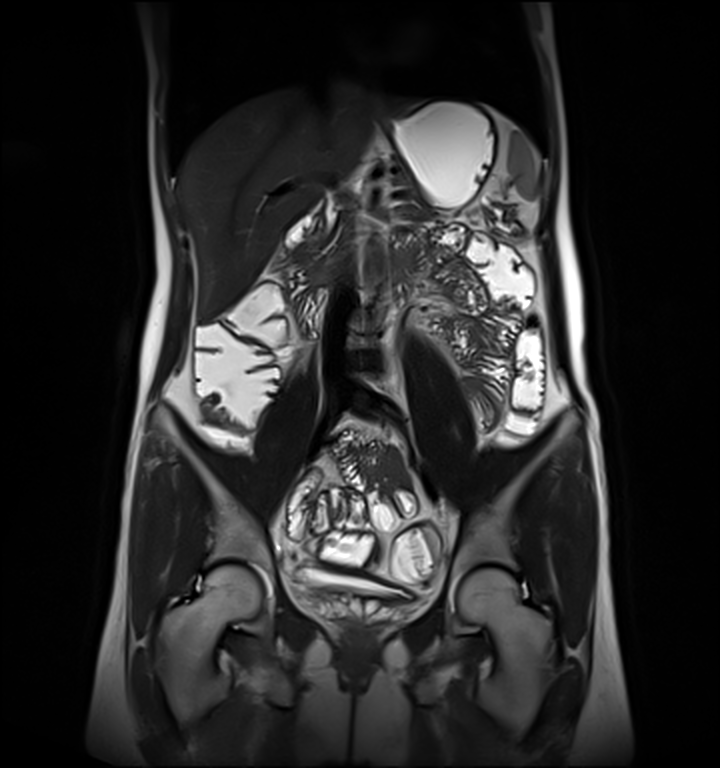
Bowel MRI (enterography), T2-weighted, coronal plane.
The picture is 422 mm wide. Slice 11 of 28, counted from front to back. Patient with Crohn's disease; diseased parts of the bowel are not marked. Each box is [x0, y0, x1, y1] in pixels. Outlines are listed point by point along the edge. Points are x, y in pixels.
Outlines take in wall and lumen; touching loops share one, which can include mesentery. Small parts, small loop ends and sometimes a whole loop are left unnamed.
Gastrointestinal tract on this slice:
- Stomach: box [386, 98, 499, 211]
- Duodenum: outline 322,198 327,200 330,208 335,208 337,229 331,238 332,242 337,240 335,247 327,253 318,253 328,241 328,232 316,231 289,256 290,262 307,272 314,286 329,288 319,339 306,341 300,339 282,286 268,275 268,268 288,224; outline 398,224 413,226 419,236 419,245 411,254 413,263 399,272 399,283 405,288 405,301 401,305 392,301 392,276 398,268 394,263 396,258 384,243 388,230
- Small intestine: outline 202,424 236,436 249,434 257,449 244,453 208,441 202,435; box [284, 428, 419, 541]; outline 428,220 459,220 469,226 471,233 463,257 473,266 489,299 500,310 523,312 523,325 531,326 515,344 513,379 507,388 505,407 497,427 489,433 476,427 448,344 426,329 426,318 456,313 456,306 442,288 425,271 412,265 420,245 416,228
- Cecum: outline 212,396 223,400 233,414 233,421 251,432 251,437 249,433 236,435 202,423 200,402
- Ascending colon: box [190, 314, 287, 431]
- Transverse colon: outline 266,274 281,286 293,318 291,353 285,357 280,357 288,333 285,315 274,313 261,319 224,315; outline 484,196 503,202 525,230 521,237 509,240 533,268 537,280 531,305 525,297 521,298 523,311 500,309 490,299 474,266 464,257 472,230 484,227 484,214 480,211
- Descending colon: outline 530,314 537,316 543,338 545,409 539,414 537,429 531,435 517,445 506,447 496,443 496,434 504,429 504,416 510,411 508,396 514,379 514,350 520,336 532,327 528,323
- Sigmoid colon: box [306, 528, 383, 569]; box [388, 518, 443, 585]